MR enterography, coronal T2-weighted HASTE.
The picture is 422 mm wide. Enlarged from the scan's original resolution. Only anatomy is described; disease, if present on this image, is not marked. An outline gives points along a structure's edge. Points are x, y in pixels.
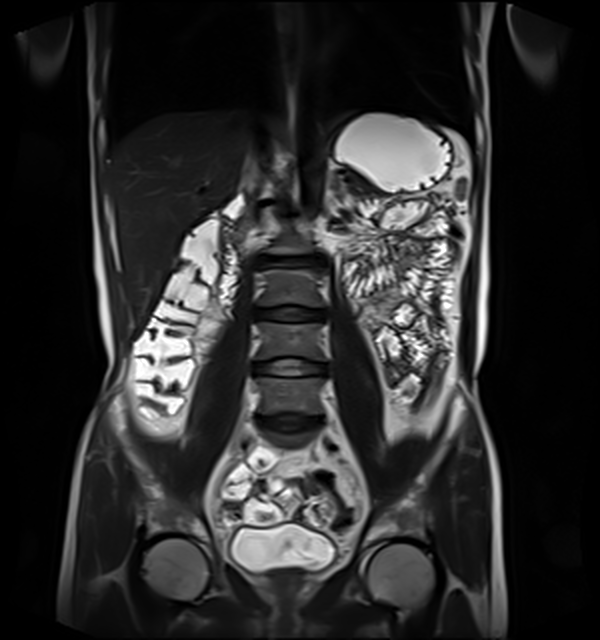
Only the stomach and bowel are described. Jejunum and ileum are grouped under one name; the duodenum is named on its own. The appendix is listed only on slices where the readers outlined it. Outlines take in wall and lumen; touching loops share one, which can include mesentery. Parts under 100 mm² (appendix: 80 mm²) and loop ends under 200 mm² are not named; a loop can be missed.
The slice passes through the stomach on the left side, the duodenum on the right side, the small intestine (jejunum and ileum) on both sides, the cecum on the right side, the ascending colon on the right side, the descending colon on the left side and the sigmoid colon.
The stomach occupies outline 368,110 415,116 439,128 453,144 453,163 449,173 429,189 386,195 351,169 338,165 330,155 338,128 348,118.
The duodenum occupies outline 238,190 247,194 247,207 243,217 233,226 235,245 241,250 241,281 231,308 233,315 228,319 210,293 210,286 218,271 218,254 222,245 222,224 216,210.
Small intestine (jejunum and ileum), 2 separate parts: outline 256,444 267,446 279,458 268,476 283,478 288,486 297,490 302,500 327,498 331,502 333,513 325,525 312,529 288,521 273,527 226,529 216,521 220,507 218,492 226,472 243,460; outline 428,192 427,197 435,202 435,207 451,216 449,235 459,244 459,257 453,266 455,299 453,307 445,314 451,343 449,349 440,345 433,352 427,367 419,374 419,391 415,399 411,403 398,403 384,381 382,364 372,340 344,293 340,262 354,239 350,231 354,198 411,198.
The cecum is seen at outline 138,384 148,394 154,390 181,392 185,403 175,415 146,419 138,411.
Ascending colon: outline 214,212 221,224 221,245 217,254 217,271 209,286 209,305 193,336 197,364 193,379 185,391 154,389 148,393 141,383 134,391 128,369 130,344 146,325 170,272 178,263 178,248 184,234.
Descending colon, 2 separate parts: outline 440,346 449,354 441,389 431,401 412,413 410,406 420,391 420,374 428,367 434,352; outline 432,190 445,190 449,194 449,199 455,206 451,215 440,211 436,202 428,197.
Sigmoid colon: outline 316,468 325,468 335,474 335,487 348,506 353,506 356,502 363,506 359,519 341,535 330,531 336,506 327,497 302,499 298,490 286,483 286,480 303,476.